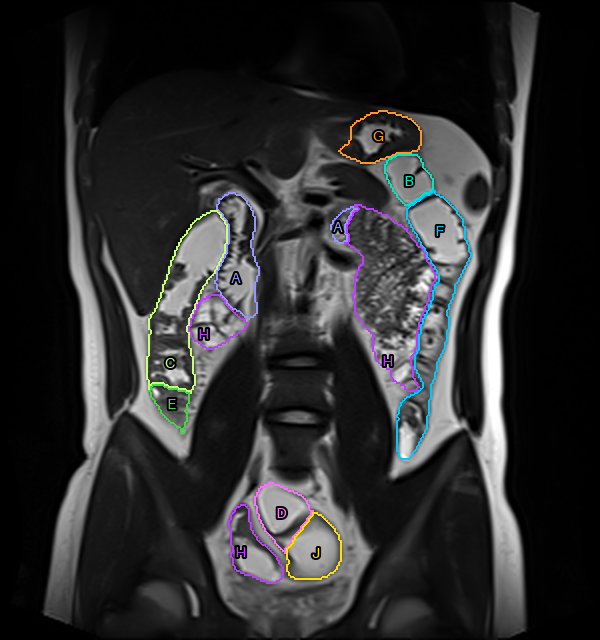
Bowel MRI (enterography), T2-weighted, coronal plane, with regions outlined and lettered.
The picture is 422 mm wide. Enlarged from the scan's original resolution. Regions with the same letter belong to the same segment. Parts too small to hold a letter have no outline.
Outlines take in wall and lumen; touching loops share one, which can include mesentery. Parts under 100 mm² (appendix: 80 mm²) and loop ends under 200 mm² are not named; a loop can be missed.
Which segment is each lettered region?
A: duodenum
B: transverse colon
C: ascending colon
D: sigmoid colon
E: cecum
F: descending colon
G: stomach
H: small bowel
J: rectum